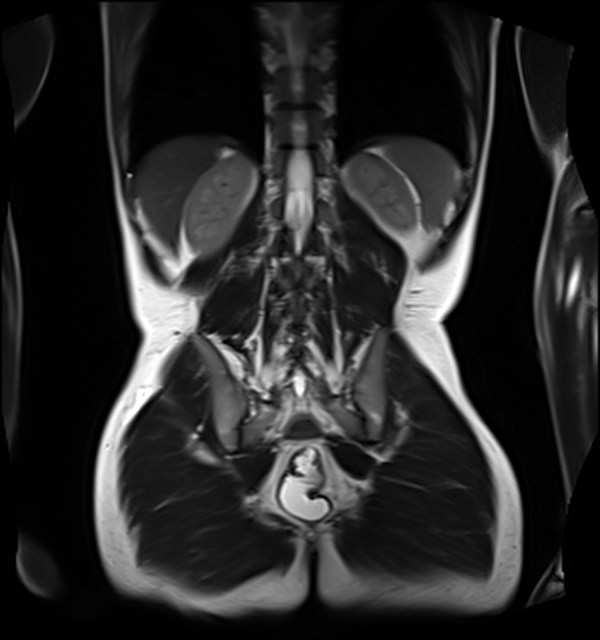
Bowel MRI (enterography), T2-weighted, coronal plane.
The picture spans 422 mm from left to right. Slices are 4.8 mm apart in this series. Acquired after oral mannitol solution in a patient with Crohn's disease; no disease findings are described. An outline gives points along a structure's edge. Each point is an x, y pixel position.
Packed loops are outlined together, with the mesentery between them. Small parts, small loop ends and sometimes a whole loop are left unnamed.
This slice shows the rectum.
The rectum is seen at outline 304,446 313,446 319,452 327,480 327,489 323,493 333,504 331,513 319,523 298,521 276,503 276,484 290,456.